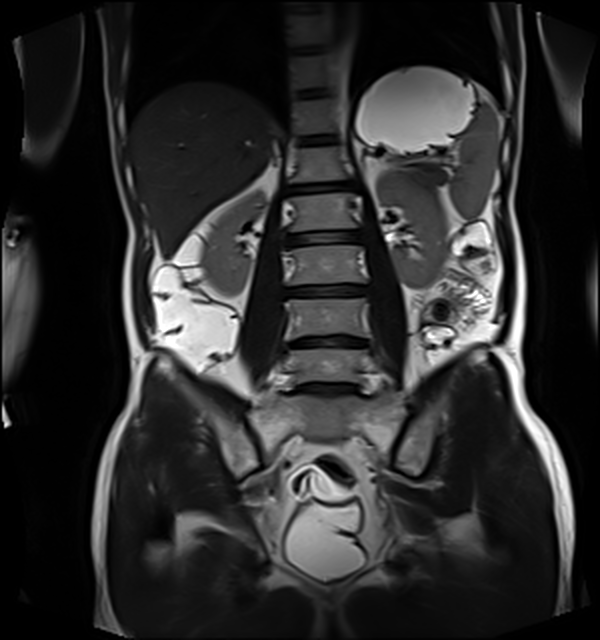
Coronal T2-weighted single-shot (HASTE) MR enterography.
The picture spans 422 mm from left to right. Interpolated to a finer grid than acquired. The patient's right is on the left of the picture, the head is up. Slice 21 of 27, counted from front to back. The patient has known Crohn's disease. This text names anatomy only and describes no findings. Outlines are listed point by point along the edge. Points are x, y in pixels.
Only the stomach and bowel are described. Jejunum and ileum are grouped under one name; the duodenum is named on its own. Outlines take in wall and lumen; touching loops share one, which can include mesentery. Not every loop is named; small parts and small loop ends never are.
This slice shows the stomach on the left side, the small bowel, the cecum on the right side, the ascending colon on the right side, the descending colon on the left side, the sigmoid colon and the rectum.
The stomach occupies outline 410,64 441,66 473,82 479,103 471,125 451,147 432,149 413,157 390,155 366,147 352,129 352,110 358,96 378,76.
Small bowel, 2 separate parts: outline 306,462 315,462 340,484 355,486 357,493 345,503 292,499 288,493 288,476; outline 456,260 465,262 477,281 491,294 489,311 476,319 473,327 458,325 456,304 440,291 440,280 446,266.
The cecum occupies outline 228,314 237,314 241,318 239,345 225,363 210,363 203,375 196,375 160,341 160,332 166,326 179,326 184,320 223,320.
The ascending colon is seen at outline 218,206 223,215 203,242 205,251 201,267 213,293 231,304 239,315 228,313 223,319 184,319 179,325 166,325 158,333 150,299 152,276 160,264 174,257 182,242 200,225 198,222.
The descending colon lies in 2 separate regions: outline 434,298 449,298 455,304 455,325 469,336 469,341 459,353 430,363 424,357 416,330 420,312; outline 456,218 487,220 493,234 495,250 495,265 491,273 474,275 465,261 460,261 450,253 448,230 452,220.
Sigmoid colon: outline 322,454 333,454 341,458 353,472 357,483 350,485 336,481 331,473 314,461.
Rectum: outline 354,496 361,498 365,508 365,523 359,539 369,559 361,571 339,583 322,585 282,559 282,532 296,504 312,500 320,504 345,504.